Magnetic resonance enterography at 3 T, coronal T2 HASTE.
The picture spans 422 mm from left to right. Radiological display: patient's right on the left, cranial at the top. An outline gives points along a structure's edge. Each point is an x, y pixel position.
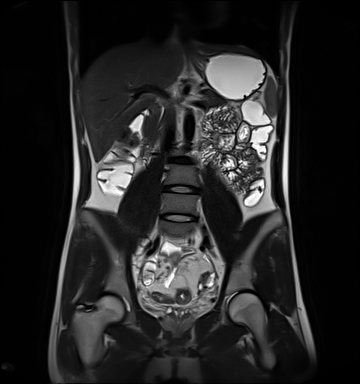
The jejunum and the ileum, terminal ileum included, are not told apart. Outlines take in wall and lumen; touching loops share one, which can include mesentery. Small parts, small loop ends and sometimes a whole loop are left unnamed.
Seen on this image: the stomach on the left side, the duodenum on the right side, the small intestine on both sides, the ascending colon on the right side, the descending colon on the left side and the sigmoid colon.
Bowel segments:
- Stomach: outline 224,52 252,55 260,58 266,66 266,77 263,84 244,100 235,101 224,98 211,88 204,78 203,69 206,60 211,55
- Duodenum: outline 145,142 153,143 157,149 157,153 146,166 143,164 140,156 142,148 141,144
- Small intestine: outline 159,252 161,255 159,256 159,263 155,270 155,279 149,286 145,286 141,281 141,268 150,257; outline 179,289 187,289 190,292 191,297 187,302 180,303 177,301 175,303 160,303 149,295 150,292 153,292 170,299 175,299 176,293; outline 185,248 193,249 194,252 181,257 177,264 173,279 168,287 165,287 163,281 171,271 172,254 183,251; outline 205,272 214,272 216,274 216,281 211,287 203,291 198,291 197,283; outline 221,105 228,105 233,108 241,120 250,127 248,143 263,170 262,175 249,184 245,193 233,189 216,167 210,164 203,164 201,161 200,146 202,137 199,131 199,122 204,112
- Ascending colon: outline 145,109 148,109 150,114 144,119 142,139 139,143 141,148 139,155 135,158 133,163 131,181 120,196 105,194 97,183 96,173 103,163 106,154 113,147 118,145 118,137 127,130 134,116
- Descending colon: outline 252,98 256,98 262,105 273,126 269,140 266,143 266,159 261,162 257,159 256,154 249,143 252,127 243,120 240,111 240,105; outline 259,177 263,177 265,180 263,195 254,206 248,207 244,205 243,198 250,184
- Sigmoid colon: outline 167,240 173,243 182,243 184,246 189,246 190,248 185,247 183,250 173,252 171,256 164,256 160,252 160,248